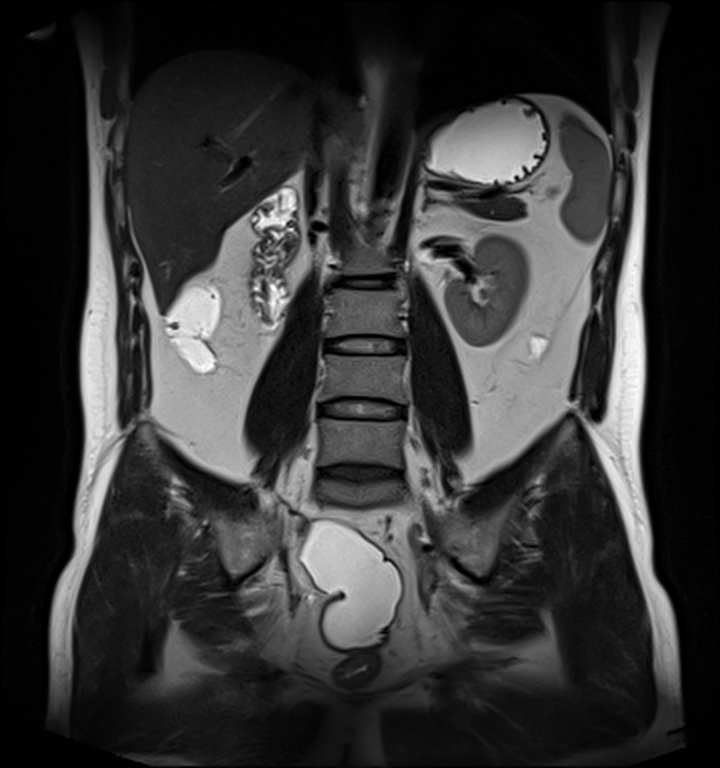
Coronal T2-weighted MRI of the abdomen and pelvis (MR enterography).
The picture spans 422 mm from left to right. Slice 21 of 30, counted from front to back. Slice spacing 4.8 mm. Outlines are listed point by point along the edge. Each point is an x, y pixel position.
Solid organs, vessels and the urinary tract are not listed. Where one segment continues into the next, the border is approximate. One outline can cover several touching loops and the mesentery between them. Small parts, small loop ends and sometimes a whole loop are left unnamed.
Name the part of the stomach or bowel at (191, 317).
Ascending colon.
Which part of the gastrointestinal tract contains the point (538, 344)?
Descending colon.
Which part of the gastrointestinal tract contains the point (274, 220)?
Duodenum.
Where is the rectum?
Outline (384, 558) (391, 558) (401, 570) (403, 599) (389, 639) (379, 650) (379, 673) (363, 687) (346, 689) (332, 677) (332, 670) (346, 654) (324, 645) (318, 631) (320, 610) (328, 598) (367, 578).
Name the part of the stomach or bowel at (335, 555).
Sigmoid colon.
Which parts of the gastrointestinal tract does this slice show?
The slice passes through the stomach on the left side, the duodenum on the right side, the ascending colon on the right side, the descending colon on the left side, the sigmoid colon and the rectum.